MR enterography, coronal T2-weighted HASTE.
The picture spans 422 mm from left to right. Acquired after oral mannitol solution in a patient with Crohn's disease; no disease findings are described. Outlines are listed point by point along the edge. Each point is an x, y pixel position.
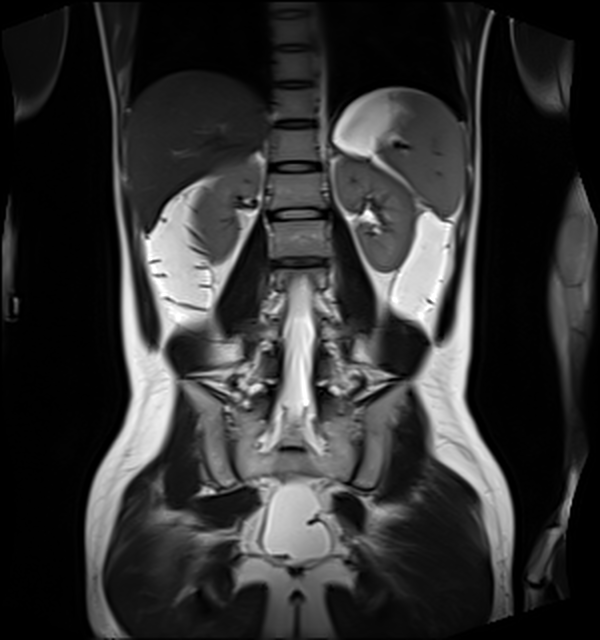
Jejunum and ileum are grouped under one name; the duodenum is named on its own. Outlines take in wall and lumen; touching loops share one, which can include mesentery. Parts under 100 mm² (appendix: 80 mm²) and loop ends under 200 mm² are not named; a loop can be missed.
Stomach: outline 382,86 405,90 401,99 407,104 407,111 395,124 403,141 382,147 369,161 334,149 328,134 340,110 352,98.
The ascending colon occupies outline 186,188 195,190 193,223 213,270 215,290 209,317 199,325 174,323 150,279 142,243 144,232 154,225 162,206.
Descending colon: outline 422,210 431,210 442,220 449,220 453,224 453,233 445,275 433,309 423,321 408,321 392,309 388,288 410,249 414,224.
The sigmoid colon lies at outline 288,480 299,480 313,486 319,501 311,497 288,497 281,493 272,493 276,486.
The rectum lies at outline 270,494 311,498 321,504 321,519 329,526 335,542 329,557 311,565 286,565 268,557 258,547 256,536.